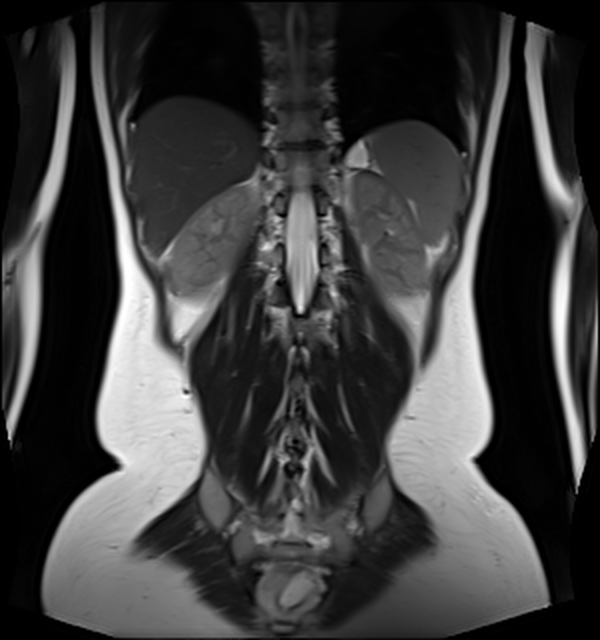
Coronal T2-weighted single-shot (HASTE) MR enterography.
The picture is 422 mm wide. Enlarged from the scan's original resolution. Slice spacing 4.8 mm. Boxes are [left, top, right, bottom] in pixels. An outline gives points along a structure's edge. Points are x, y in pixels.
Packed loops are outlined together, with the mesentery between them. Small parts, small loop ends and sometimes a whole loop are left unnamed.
Seen on this image: the stomach to the left of the midline and the rectum.
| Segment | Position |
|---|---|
| stomach | box [344, 138, 371, 169] |
| rectum | box [276, 568, 317, 611] |